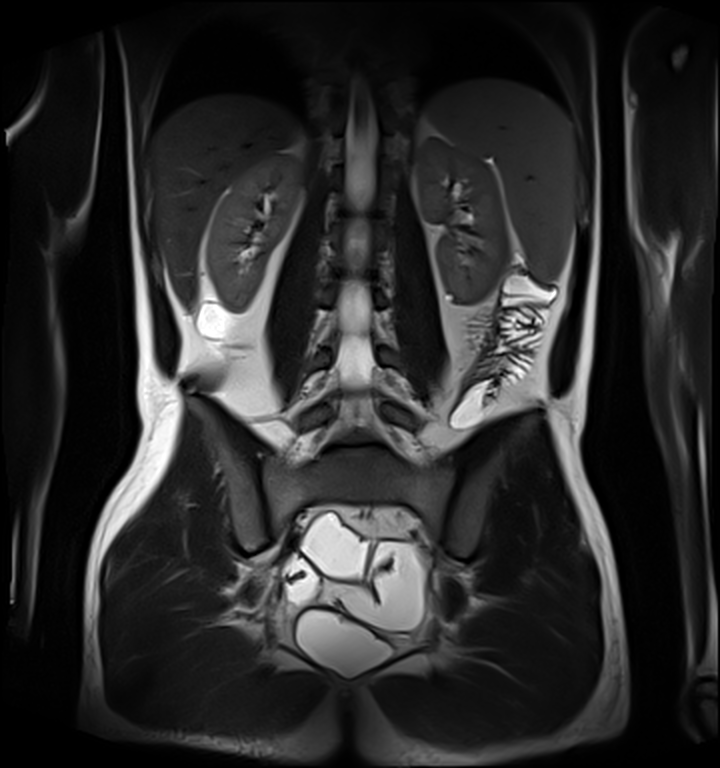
Coronal T2-weighted single-shot (HASTE) MR enterography.
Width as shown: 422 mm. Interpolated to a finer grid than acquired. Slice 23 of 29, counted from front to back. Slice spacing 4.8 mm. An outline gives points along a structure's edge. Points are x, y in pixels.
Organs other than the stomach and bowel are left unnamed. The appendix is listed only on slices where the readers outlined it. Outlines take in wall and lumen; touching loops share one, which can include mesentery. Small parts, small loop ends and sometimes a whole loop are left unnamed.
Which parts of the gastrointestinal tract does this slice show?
The slice passes through the small intestine on both sides of the midline, the ascending colon on the patient's right, the descending colon on the patient's left, the sigmoid colon and the rectum.
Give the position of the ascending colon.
Outline 204,296 215,298 231,316 223,359 216,359 208,353 204,340 194,329 192,318.
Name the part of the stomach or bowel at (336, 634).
Rectum.
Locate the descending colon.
Outline 490,374 495,375 483,392 483,399 489,407 479,419 474,419 460,409 458,388 464,378 470,384 477,384; outline 516,252 525,258 527,271 534,280 542,286 559,288 559,295 549,306 545,319 540,308 531,301 521,305 508,303 496,307 495,311 492,309 492,300.
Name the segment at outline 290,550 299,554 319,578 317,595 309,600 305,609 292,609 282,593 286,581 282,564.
Small intestine.